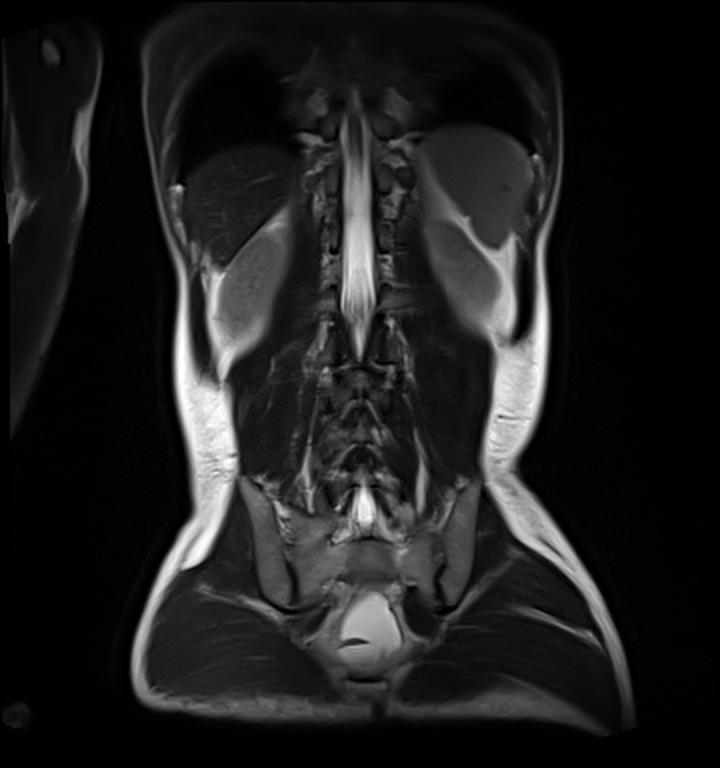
Coronal T2-weighted single-shot (HASTE) MR enterography.
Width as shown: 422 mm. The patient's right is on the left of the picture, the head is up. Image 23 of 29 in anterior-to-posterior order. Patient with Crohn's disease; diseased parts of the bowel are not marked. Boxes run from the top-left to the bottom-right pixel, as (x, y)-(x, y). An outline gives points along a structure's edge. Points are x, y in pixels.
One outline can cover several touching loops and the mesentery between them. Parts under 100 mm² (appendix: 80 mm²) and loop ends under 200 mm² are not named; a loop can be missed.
Gastrointestinal tract on this slice:
- Rectum: box (336, 590)-(403, 669)